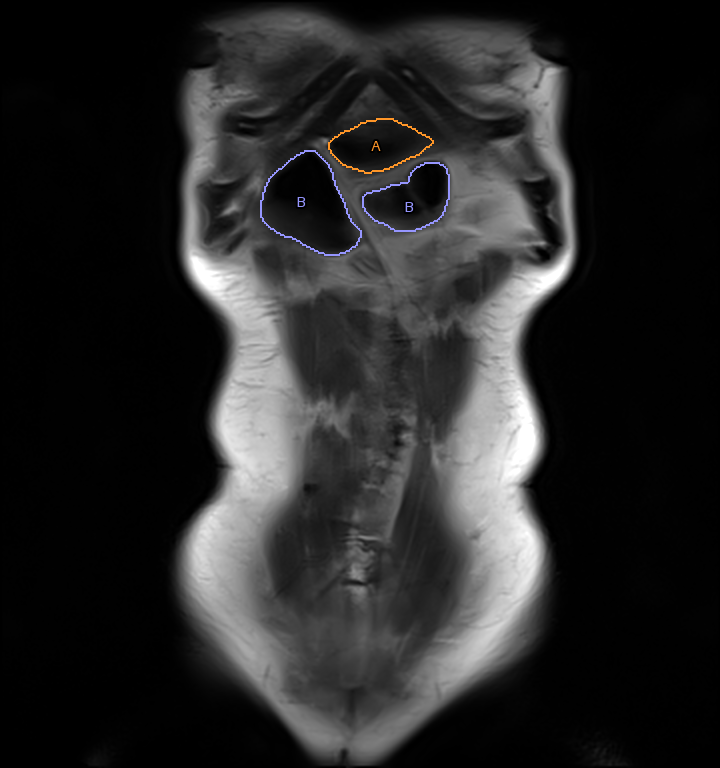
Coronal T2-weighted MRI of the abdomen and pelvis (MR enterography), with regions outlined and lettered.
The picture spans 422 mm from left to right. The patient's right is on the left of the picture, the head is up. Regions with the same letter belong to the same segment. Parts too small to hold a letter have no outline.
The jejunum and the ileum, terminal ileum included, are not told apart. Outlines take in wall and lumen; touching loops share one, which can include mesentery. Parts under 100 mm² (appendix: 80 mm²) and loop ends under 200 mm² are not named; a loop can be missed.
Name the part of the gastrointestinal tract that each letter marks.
A: stomach
B: transverse colon